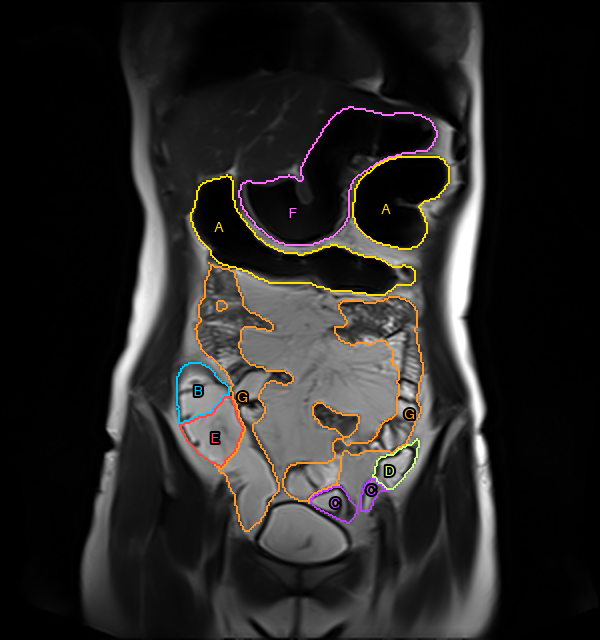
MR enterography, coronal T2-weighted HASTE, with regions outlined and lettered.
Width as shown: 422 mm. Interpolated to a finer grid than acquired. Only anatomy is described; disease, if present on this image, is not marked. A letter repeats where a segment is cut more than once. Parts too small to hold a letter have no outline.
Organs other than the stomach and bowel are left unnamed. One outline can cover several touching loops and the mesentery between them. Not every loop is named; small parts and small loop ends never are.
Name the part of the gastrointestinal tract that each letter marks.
A: transverse colon
B: ascending colon
C: sigmoid colon
D: descending colon
E: cecum
F: stomach
G: small intestine